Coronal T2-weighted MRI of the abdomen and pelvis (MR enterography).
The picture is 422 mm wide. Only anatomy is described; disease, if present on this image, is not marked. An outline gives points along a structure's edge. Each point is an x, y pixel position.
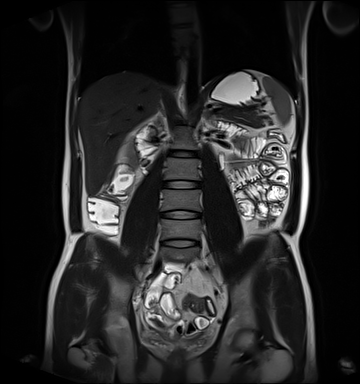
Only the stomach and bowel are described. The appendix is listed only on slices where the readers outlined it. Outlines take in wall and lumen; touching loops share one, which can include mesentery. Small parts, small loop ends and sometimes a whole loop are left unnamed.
The slice passes through the stomach to the left of the midline, the duodenum on both sides of the midline, the small intestine on both sides of the midline, the ascending colon to the right of the midline, the descending colon to the left of the midline, the sigmoid colon and the rectum.
{"stomach": "outline (239, 70) (251, 73) (258, 80) (261, 89) (259, 99) (249, 106) (232, 106) (211, 99) (209, 93) (213, 86) (225, 75)", "duodenum": "outline (149, 122) (152, 123) (154, 128) (148, 137) (148, 141) (150, 144) (155, 145) (157, 150) (147, 171) (143, 173) (139, 157) (134, 148) (133, 137) (142, 126); outline (216, 119) (224, 120) (230, 123) (231, 126) (228, 134) (214, 125) (214, 120)", "small intestine": "outline (166, 264) (171, 265) (173, 269) (179, 271) (182, 276) (181, 281) (170, 290) (174, 303) (181, 313) (181, 317) (185, 320) (192, 320) (197, 316) (204, 316) (211, 321) (206, 328) (192, 335) (173, 336) (170, 328) (174, 322) (163, 314) (163, 326) (150, 326) (144, 319) (145, 307) (143, 300) (145, 291); outline (231, 123) (244, 128) (246, 132) (241, 135) (229, 137) (226, 134) (228, 135) (231, 130); outline (257, 136) (269, 141) (275, 141) (285, 149) (287, 154) (285, 166) (289, 172) (288, 189) (281, 213) (278, 216) (275, 218) (268, 214) (262, 218) (255, 217) (251, 220) (245, 220) (241, 216) (229, 187) (228, 174) (231, 169) (251, 162) (250, 159) (237, 157) (232, 151) (233, 148) (241, 147) (250, 138)", "ascending colon": "outline (118, 164) (127, 165) (134, 173) (134, 179) (128, 189) (127, 198) (118, 202) (120, 207) (119, 230) (113, 239) (110, 239) (90, 221) (86, 209) (86, 199) (88, 196) (95, 195) (104, 188) (111, 180)", "descending colon": "outline (268, 215) (274, 217) (274, 221) (265, 227) (259, 227) (258, 220) (264, 219); outline (271, 128) (278, 129) (284, 135) (287, 142) (283, 143) (277, 138) (268, 137) (267, 131)", "sigmoid colon": "outline (187, 293) (192, 293) (200, 297) (209, 296) (216, 308) (216, 315) (211, 317) (206, 312) (196, 313) (185, 310) (182, 307) (182, 300)", "rectum": "outline (177, 348) (184, 349) (186, 354) (181, 363) (175, 365) (169, 360) (169, 356)"}